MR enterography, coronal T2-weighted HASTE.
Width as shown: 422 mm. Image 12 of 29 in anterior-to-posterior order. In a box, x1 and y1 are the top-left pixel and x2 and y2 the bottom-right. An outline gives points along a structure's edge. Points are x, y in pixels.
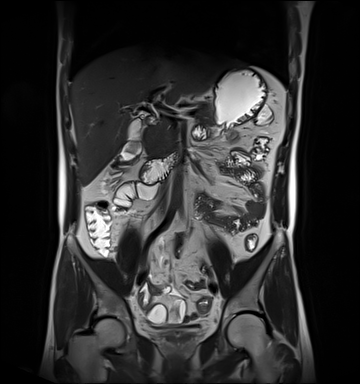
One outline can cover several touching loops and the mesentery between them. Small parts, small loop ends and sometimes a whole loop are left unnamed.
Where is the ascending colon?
Box x1=84 y1=199 x2=112 y2=256.
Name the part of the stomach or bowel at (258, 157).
Small intestine (jejunum and ileum).
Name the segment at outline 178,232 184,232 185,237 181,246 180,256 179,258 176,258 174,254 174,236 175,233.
Sigmoid colon.
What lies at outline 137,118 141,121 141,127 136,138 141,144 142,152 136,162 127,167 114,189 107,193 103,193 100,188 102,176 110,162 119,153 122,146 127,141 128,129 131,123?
Transverse colon.
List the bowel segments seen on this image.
The slice passes through the stomach to the left of the midline, the duodenum on both sides of the midline, the small intestine (jejunum and ileum) on both sides of the midline, the ascending colon to the right of the midline, the transverse colon on both sides of the midline, the descending colon to the left of the midline and the sigmoid colon.